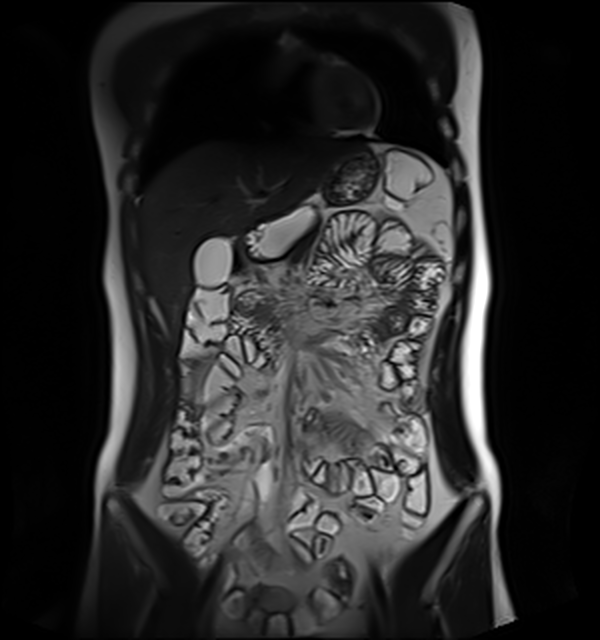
Magnetic resonance enterography at 3 T, coronal T2 HASTE.
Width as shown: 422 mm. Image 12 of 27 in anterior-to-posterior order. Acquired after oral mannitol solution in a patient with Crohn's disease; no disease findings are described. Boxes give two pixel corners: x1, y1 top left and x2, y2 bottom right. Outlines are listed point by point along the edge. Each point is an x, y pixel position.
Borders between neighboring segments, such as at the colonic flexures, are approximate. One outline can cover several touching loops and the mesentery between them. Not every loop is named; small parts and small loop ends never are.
Seen on this image: the stomach on both sides of the midline, the small bowel on both sides of the midline, the cecum on the patient's right, the ascending colon on the patient's right, the transverse colon on the patient's left and the sigmoid colon on the patient's left.
Stomach, 2 separate parts: box x1=242 y1=204 x2=319 y2=263; box x1=322 y1=148 x2=381 y2=205.
The small bowel lies in 7 separate regions: outline 202,484 223,490 229,496 229,505 215,520 209,540 209,551 219,556 219,563 211,569 200,569 182,549 182,536 192,522 174,525 160,513 160,508 168,500 193,492; outline 248,288 261,290 279,300 285,345 275,371 258,371 249,365 243,366 243,375 237,380 243,401 233,416 235,443 227,457 222,457 220,450 208,443 200,429 200,418 204,413 200,394 208,368 230,333 228,320 232,298; outline 226,562 237,568 235,583 238,586 246,590 258,584 281,586 300,604 314,588 329,588 339,604 337,613 313,633 270,639 243,619 230,619 222,613 220,566; outline 250,520 259,528 261,537 275,554 267,569 260,569 249,553 232,545 232,536; box x1=252 y1=460 x2=277 y2=501; box x1=286 y1=488 x2=341 y2=565; outline 338,210 365,210 376,220 397,216 416,238 423,240 445,262 445,279 437,288 433,327 417,364 423,402 421,415 427,426 425,463 405,478 397,499 388,503 369,525 362,525 348,515 354,497 351,491 330,495 314,485 302,473 300,465 304,454 321,456 328,462 346,457 340,446 325,433 306,431 302,427 302,418 310,408 317,408 322,414 339,414 361,426 367,432 367,441 359,454 362,460 368,457 368,448 376,442 385,442 396,425 389,415 380,411 380,404 395,402 398,394 380,389 378,374 382,360 398,338 392,337 367,353 362,353 356,343 358,334 382,313 388,300 381,293 371,297 350,297 341,289 306,285 306,268 312,261 326,220.
The cecum lies at box x1=162 y1=460 x2=193 y2=499.
Ascending colon: outline 226,284 233,286 227,318 229,333 219,353 205,368 195,394 195,401 203,406 199,416 203,451 201,463 194,467 179,459 168,459 168,434 178,396 184,389 184,382 176,369 176,348 192,290 215,290.
The transverse colon occupies box x1=382 y1=148 x2=433 y2=211.
The sigmoid colon appears in 2 parts: box x1=324 y1=556 x2=355 y2=605; box x1=400 y1=462 x2=431 y2=541.